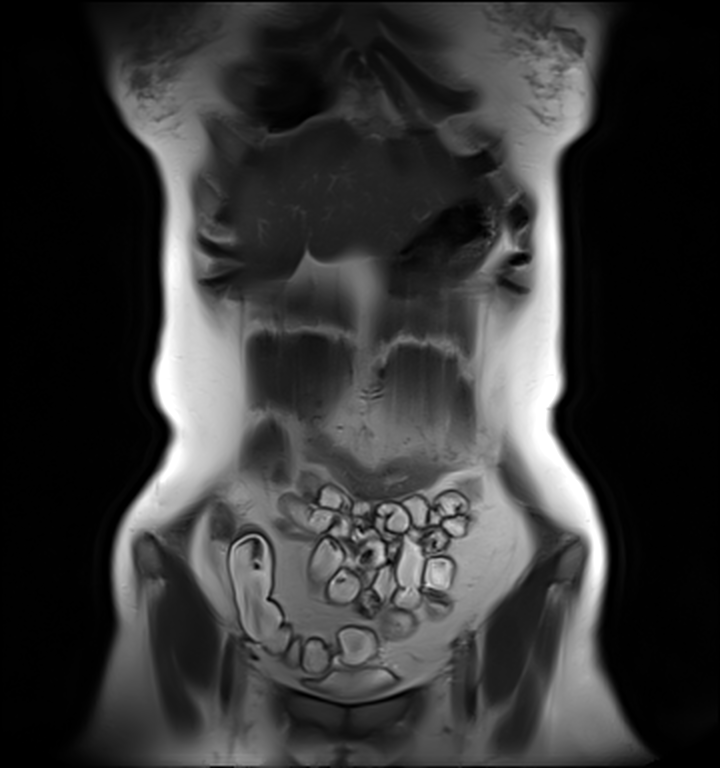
Coronal T2-weighted single-shot (HASTE) MR enterography.
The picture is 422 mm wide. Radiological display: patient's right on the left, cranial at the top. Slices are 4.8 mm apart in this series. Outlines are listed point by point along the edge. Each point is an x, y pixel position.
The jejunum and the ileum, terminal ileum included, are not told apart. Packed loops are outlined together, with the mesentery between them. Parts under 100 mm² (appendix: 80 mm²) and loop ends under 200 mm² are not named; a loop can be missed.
This slice shows the stomach, the small intestine on both sides of the midline, the ascending colon to the right of the midline and the transverse colon on both sides of the midline.
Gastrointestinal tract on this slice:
- Stomach: outline 460,200 493,200 497,204 499,233 479,265 461,279 428,285 417,297 392,295 384,285 390,260 430,218
- Small intestine: outline 302,472 311,472 322,482 333,482 352,500 368,502 401,500 416,492 428,500 442,490 465,492 473,504 475,521 463,537 452,539 445,550 455,558 455,579 439,592 453,600 451,613 441,621 418,625 417,635 407,643 390,643 378,633 379,645 369,661 357,667 328,667 321,675 294,669 281,657 270,655 257,641 248,641 234,613 226,567 228,544 246,524 255,524 271,540 275,558 273,599 281,606 292,630 310,638 319,636 335,648 336,632 342,626 367,626 377,632 378,620 390,607 386,605 373,619 362,619 351,603 328,603 324,599 324,584 314,585 308,575 308,554 312,548 284,539 272,529 272,520 282,515 276,509 276,500 284,492 294,491
- Ascending colon: outline 222,502 227,504 229,513 235,518 235,525 227,539 212,539 212,508
- Transverse colon: outline 304,420 311,420 322,434 333,438 336,446 349,450 368,468 377,470 394,456 415,454 432,462 447,464 449,469 440,473 431,487 418,489 411,495 381,499 354,497 325,469 314,465 300,453